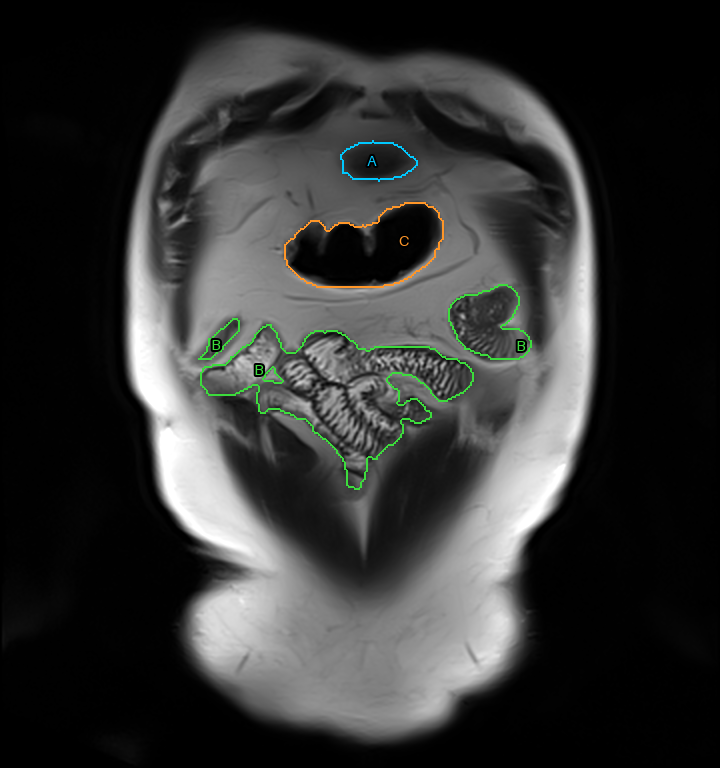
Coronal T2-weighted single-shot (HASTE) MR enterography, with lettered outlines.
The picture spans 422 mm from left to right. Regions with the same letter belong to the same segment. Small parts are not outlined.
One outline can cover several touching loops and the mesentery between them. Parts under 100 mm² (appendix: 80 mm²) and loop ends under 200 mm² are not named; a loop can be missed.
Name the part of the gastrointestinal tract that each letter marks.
A: stomach
B: small intestine
C: transverse colon